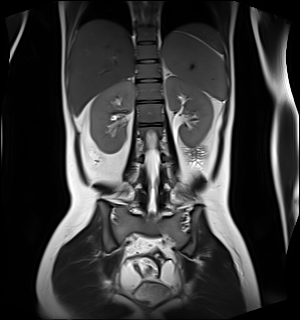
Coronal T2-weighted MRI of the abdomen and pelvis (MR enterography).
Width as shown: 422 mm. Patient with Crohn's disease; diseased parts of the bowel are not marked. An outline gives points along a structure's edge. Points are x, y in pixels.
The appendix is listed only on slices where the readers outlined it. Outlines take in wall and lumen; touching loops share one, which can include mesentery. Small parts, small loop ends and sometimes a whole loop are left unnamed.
The slice passes through the small intestine on both sides of the midline, the sigmoid colon and the rectum.
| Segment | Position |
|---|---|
| small intestine | outline (139, 254) (146, 254) (159, 264) (156, 279) (144, 279) (133, 287) (126, 290) (121, 286) (120, 265) (125, 259); outline (198, 147) (204, 148) (207, 153) (206, 157) (202, 164) (199, 163) (196, 167) (191, 167) (188, 164) (188, 160) (184, 156) (183, 151) (184, 149) (194, 149) |
| sigmoid colon | outline (155, 246) (157, 246) (158, 249) (163, 253) (163, 255) (166, 258) (173, 260) (175, 263) (177, 271) (173, 281) (173, 287) (171, 289) (168, 285) (164, 285) (157, 281) (160, 273) (159, 269) (161, 266) (161, 262) (153, 253) (153, 248) |
| rectum | outline (143, 281) (152, 281) (160, 283) (164, 286) (168, 286) (170, 288) (170, 296) (156, 306) (146, 306) (136, 300) (131, 293) (131, 291) |